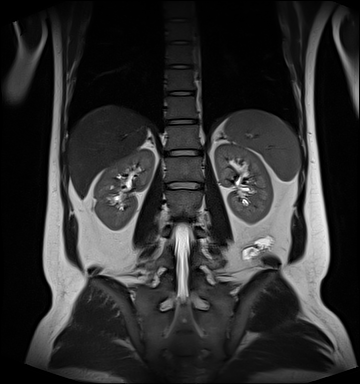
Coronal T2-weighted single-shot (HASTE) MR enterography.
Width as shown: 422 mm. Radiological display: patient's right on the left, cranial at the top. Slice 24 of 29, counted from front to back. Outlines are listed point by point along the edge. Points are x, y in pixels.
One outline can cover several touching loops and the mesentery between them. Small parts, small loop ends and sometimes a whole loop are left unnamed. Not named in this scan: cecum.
The slice passes through the descending colon on the left side.
{"descending colon": "outline (266, 235) (270, 235) (274, 239) (271, 249) (252, 259) (243, 260) (241, 258) (241, 251) (243, 248) (251, 245) (255, 239)"}